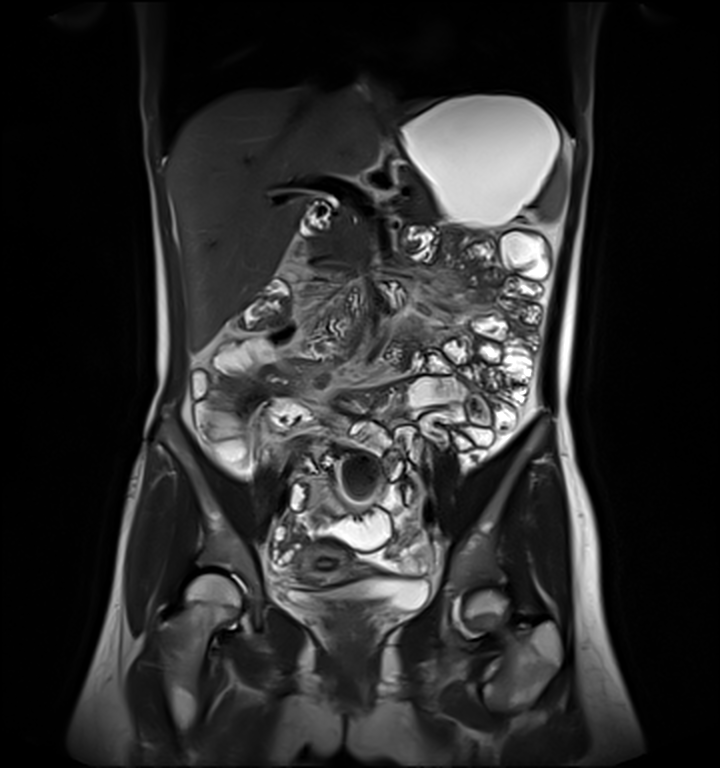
Bowel MRI (enterography), T2-weighted, coronal plane.
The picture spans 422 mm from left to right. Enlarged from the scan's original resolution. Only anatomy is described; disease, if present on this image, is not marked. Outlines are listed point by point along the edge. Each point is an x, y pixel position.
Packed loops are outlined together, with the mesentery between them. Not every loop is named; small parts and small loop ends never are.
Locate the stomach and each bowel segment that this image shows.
The slice passes through the stomach on the left side, the duodenum on both sides, the jejunum/ileum on both sides, the cecum on the right side, the ascending colon on the right side, the descending colon on the left side and the sigmoid colon on both sides.
The stomach occupies outline 464,92 529,96 551,112 563,136 555,173 537,203 521,217 491,231 442,225 428,188 396,145 400,122 440,98.
The duodenum lies in 4 separate regions: outline 312,198 325,198 333,206 333,223 325,233 304,239 296,231 296,222 304,204; outline 356,278 365,280 371,305 367,313 355,322 351,337 347,341 338,341 331,335 316,333 316,320 338,307 346,286; outline 378,276 403,282 405,305 401,311 392,313 386,309 384,296 374,283; outline 406,222 437,228 435,237 420,247 413,257 406,255 396,243 398,230.
The jejunum/ileum lies in 2 separate regions: outline 312,334 333,338 345,361 338,367 335,361 322,359 305,375 293,380 295,397 313,414 311,425 294,427 285,435 270,433 254,415 260,405 256,388 234,376 253,376 256,370 267,368 278,358 303,350; outline 438,228 459,228 491,236 497,263 506,272 541,282 539,349 527,399 517,410 515,427 498,437 487,457 473,467 462,469 451,449 431,456 419,472 417,499 411,506 407,531 383,549 360,557 335,541 308,541 308,534 301,527 292,527 286,517 294,480 299,478 309,486 310,510 325,506 338,516 363,512 384,491 384,466 373,453 356,447 348,437 350,418 391,420 406,408 453,406 470,397 470,386 461,377 404,377 403,371 382,357 392,340 417,340 422,346 437,346 444,338 463,332 472,316 488,309 466,297 449,265 412,261 414,254 436,237.
The cecum occupies outline 192,416 204,424 239,424 239,431 247,440 245,459 233,469 220,469 206,451 206,436 194,427.
Ascending colon: outline 272,278 285,278 291,284 291,313 299,327 289,345 279,346 277,357 267,367 233,376 255,388 259,396 255,413 241,423 204,423 196,419 188,407 192,370 213,372 210,354 220,342 256,333 238,327 236,322 264,293.
The descending colon is seen at outline 508,228 529,228 543,234 551,248 547,277 532,279 500,265 496,242.
The sigmoid colon appears in 2 parts: outline 332,444 339,446 338,452 344,448 365,450 381,462 385,474 383,491 379,499 363,511 350,511 334,497 328,477 329,465 317,473 304,473 298,469 302,456 309,454 314,460 319,460; outline 406,376 461,378 469,386 469,397 453,405 406,407 391,419 348,417 340,415 332,405 338,394.